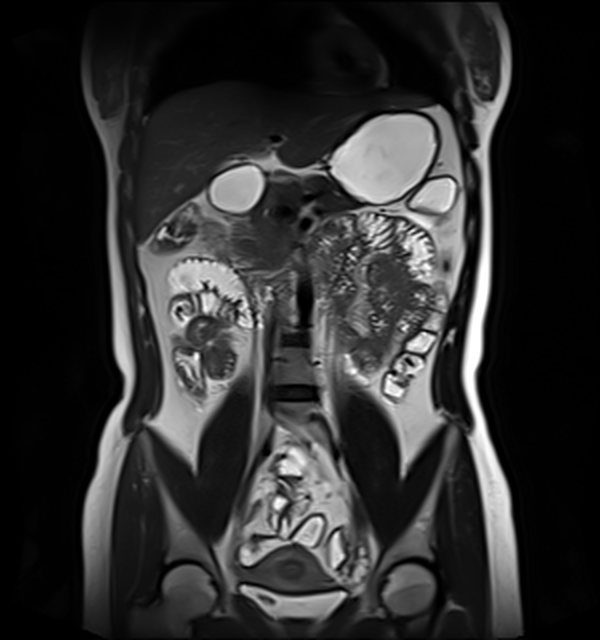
Coronal T2-weighted MRI of the abdomen and pelvis (MR enterography).
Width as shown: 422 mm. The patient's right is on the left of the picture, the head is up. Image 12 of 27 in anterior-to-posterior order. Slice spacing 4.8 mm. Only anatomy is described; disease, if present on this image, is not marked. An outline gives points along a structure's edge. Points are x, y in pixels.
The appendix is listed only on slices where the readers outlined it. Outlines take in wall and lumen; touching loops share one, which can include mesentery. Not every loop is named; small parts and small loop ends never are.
Seen on this image: the stomach to the left of the midline, the duodenum, the small intestine on both sides of the midline, the ascending colon to the right of the midline, the transverse colon on both sides of the midline, the descending colon to the left of the midline and the sigmoid colon.
{"stomach": "outline (386, 110) (417, 110) (429, 114) (439, 126) (441, 147) (429, 177) (419, 187) (395, 203) (366, 205) (340, 189) (328, 175) (324, 162) (330, 150) (360, 120)", "duodenum": "outline (332, 218) (337, 218) (341, 231) (330, 235) (321, 244) (311, 271) (293, 286) (291, 295) (270, 305) (265, 317) (257, 323) (252, 300) (244, 282) (231, 267) (218, 261) (208, 251) (206, 240) (200, 235) (202, 222) (221, 222) (231, 244) (229, 253) (243, 258) (256, 274) (269, 278) (280, 269) (296, 246) (303, 244) (318, 226); outline (232, 162) (255, 164) (263, 168) (267, 176) (267, 189) (263, 197) (251, 206) (249, 213) (241, 217) (216, 211) (206, 199) (206, 186) (210, 178) (220, 168)", "small intestine": "outline (188, 256) (211, 258) (231, 268) (243, 282) (251, 300) (257, 325) (242, 329) (232, 323) (221, 330) (237, 356) (235, 369) (227, 379) (212, 379) (204, 371) (200, 352) (186, 341) (184, 328) (168, 315) (170, 298) (176, 293) (168, 283) (168, 272) (176, 262); outline (276, 478) (286, 486) (293, 486) (296, 492) (309, 494) (311, 501) (303, 517) (289, 534) (293, 543) (282, 545) (253, 567) (242, 567) (234, 557) (236, 548) (252, 534) (267, 536) (272, 533) (272, 528) (268, 525) (268, 514) (270, 500) (276, 491); outline (366, 210) (405, 216) (431, 234) (435, 242) (435, 265) (427, 281) (437, 297) (435, 309) (421, 327) (396, 345) (383, 365) (364, 383) (359, 377) (344, 371) (338, 341) (340, 296) (335, 289) (324, 293) (318, 287) (312, 279) (312, 266) (322, 244) (342, 231) (338, 216)", "ascending colon": "outline (172, 218) (195, 222) (195, 235) (181, 249) (154, 251) (150, 244) (156, 230); outline (174, 336) (185, 338) (201, 356) (205, 393) (199, 399) (192, 397) (176, 379) (174, 354) (168, 349) (168, 342)", "transverse colon": "outline (186, 204) (197, 204) (201, 208) (201, 215) (197, 219) (174, 217); outline (438, 174) (453, 176) (459, 184) (459, 195) (455, 205) (441, 214) (439, 223) (433, 229) (426, 229) (404, 211) (404, 202) (430, 176)", "descending colon": "outline (440, 280) (449, 284) (449, 293) (445, 296) (447, 303) (441, 314) (437, 339) (427, 354) (423, 371) (413, 380) (405, 399) (397, 405) (388, 405) (380, 397) (382, 374) (398, 353) (400, 344) (419, 330) (436, 309) (436, 284); outline (444, 252) (453, 256) (453, 273) (449, 277) (440, 273) (440, 256)", "sigmoid colon": "outline (288, 442) (297, 442) (309, 456) (303, 477) (293, 485) (286, 485) (276, 477) (270, 465) (270, 460) (288, 449); outline (310, 512) (321, 512) (327, 520) (319, 549) (306, 549) (290, 535) (300, 520); outline (336, 526) (345, 528) (349, 557) (341, 569) (332, 571) (324, 561) (324, 542)"}